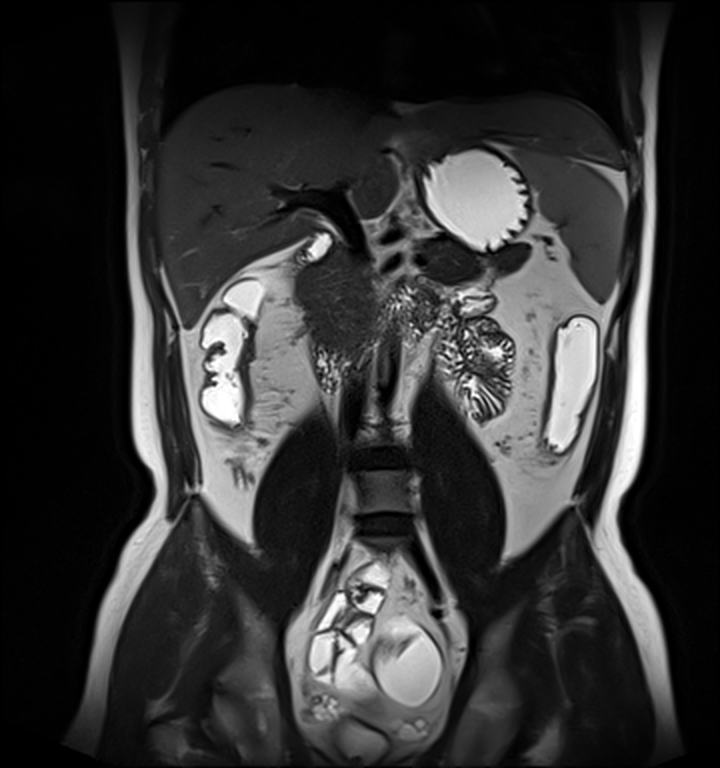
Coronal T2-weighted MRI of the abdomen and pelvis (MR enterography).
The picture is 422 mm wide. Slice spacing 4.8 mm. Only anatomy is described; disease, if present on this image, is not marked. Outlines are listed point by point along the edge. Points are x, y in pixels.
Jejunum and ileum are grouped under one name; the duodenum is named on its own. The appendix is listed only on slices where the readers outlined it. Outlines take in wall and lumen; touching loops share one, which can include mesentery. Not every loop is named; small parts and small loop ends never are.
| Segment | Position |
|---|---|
| stomach | outline 470,144 485,144 503,152 523,172 531,192 533,215 527,227 493,253 478,253 438,227 422,209 416,191 414,178 424,160 |
| duodenum | outline 318,228 327,228 335,236 329,253 317,265 303,271 290,271 290,256; outline 414,276 425,276 445,286 437,292 435,301 423,310 423,333 417,343 404,347 400,320 394,319 379,334 379,345 371,348 371,357 361,371 352,371 335,393 326,393 312,373 310,340 323,344 328,350 353,348 374,331 374,314 390,297 388,292 391,294 |
| jejunum/ileum | outline 370,560 385,562 391,572 373,633 359,648 359,661 367,668 371,683 355,693 338,691 314,681 306,667 306,648 316,618 330,598 344,589 358,566, minus the area inside outline 352,608 355,610 355,613 345,622 345,625 341,629 338,629 336,626; outline 468,284 483,284 497,296 497,307 491,315 515,342 511,393 505,411 483,425 466,417 454,386 436,369 432,336 424,333 422,323 424,310 436,301 440,290 |
| appendix | outline 224,458 239,458 245,473 253,474 251,491 240,491 236,487 234,472 |
| ascending colon | outline 248,272 261,276 267,297 257,318 255,357 249,364 251,423 245,429 228,431 214,427 198,405 198,392 204,383 204,352 198,347 198,332 208,312 220,305 222,292 |
| descending colon | outline 572,314 587,314 599,324 599,373 573,451 552,457 540,445 542,406 550,369 548,342 556,326 |
| sigmoid colon | outline 400,614 421,624 445,654 441,683 429,699 415,707 384,703 372,687 368,667 372,646 384,633 386,624 |
| rectum | outline 344,714 375,724 391,738 389,755 375,767 356,767 355,759 344,761 334,749 332,726 |